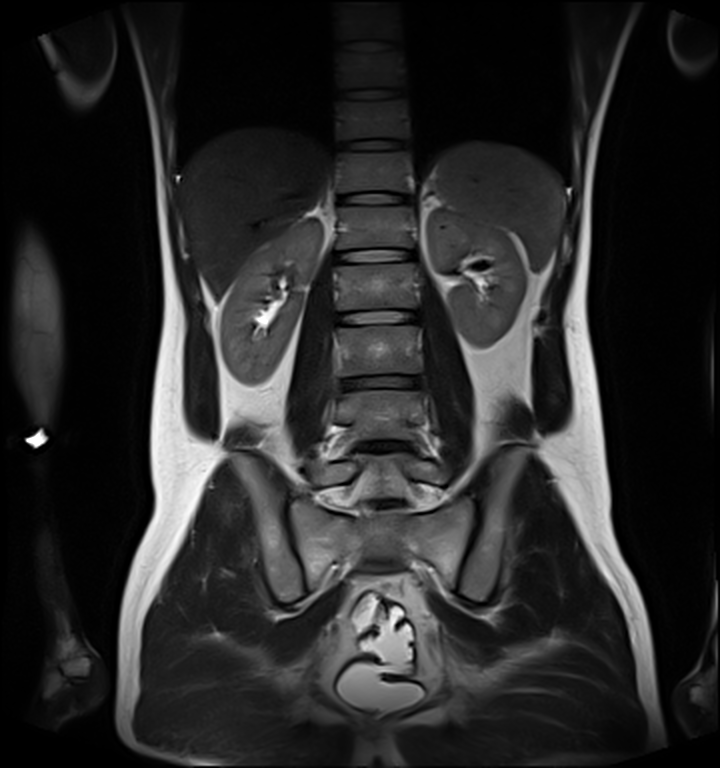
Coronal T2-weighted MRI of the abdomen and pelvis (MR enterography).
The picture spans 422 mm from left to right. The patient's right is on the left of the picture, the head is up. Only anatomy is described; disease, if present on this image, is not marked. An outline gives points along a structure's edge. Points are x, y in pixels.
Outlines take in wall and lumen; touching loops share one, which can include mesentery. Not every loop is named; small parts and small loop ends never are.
The small bowel occupies outline 364,590 383,594 387,598 387,613 379,623 360,633 352,627 348,612.
The sigmoid colon is seen at outline 388,598 399,602 405,608 407,615 402,615 397,619 388,617 382,621 388,613.
Rectum: outline 402,616 415,626 415,679 427,688 427,695 405,711 370,717 340,701 332,689 332,680 340,666 358,653 356,638 364,630.